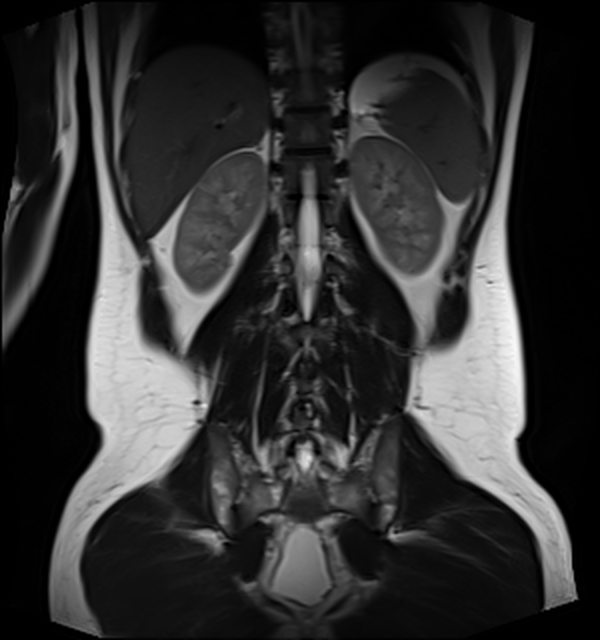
Magnetic resonance enterography at 3 T, coronal T2 HASTE.
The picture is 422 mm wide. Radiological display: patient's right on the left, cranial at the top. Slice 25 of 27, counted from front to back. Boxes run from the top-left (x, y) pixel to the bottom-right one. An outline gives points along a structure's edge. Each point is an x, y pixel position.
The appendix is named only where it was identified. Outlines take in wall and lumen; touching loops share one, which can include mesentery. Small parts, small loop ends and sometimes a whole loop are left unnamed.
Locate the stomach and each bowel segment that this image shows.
The stomach is seen at box (350, 62) to (405, 123).
The rectum occupies box (270, 520) to (335, 607).